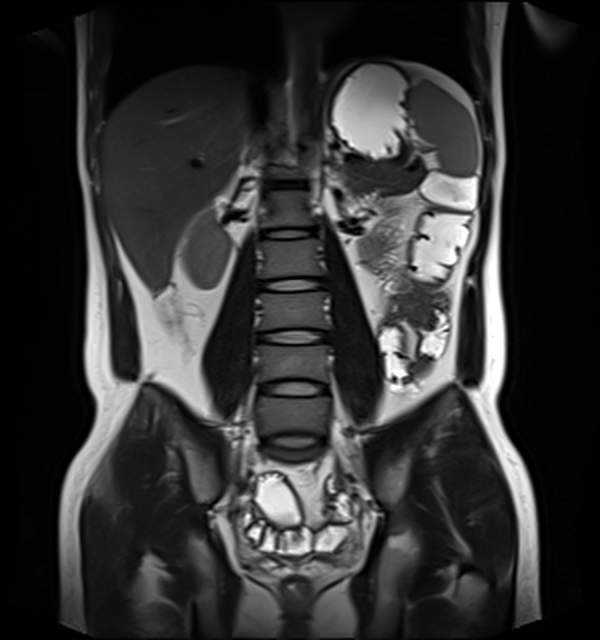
MR enterography, coronal T2-weighted HASTE.
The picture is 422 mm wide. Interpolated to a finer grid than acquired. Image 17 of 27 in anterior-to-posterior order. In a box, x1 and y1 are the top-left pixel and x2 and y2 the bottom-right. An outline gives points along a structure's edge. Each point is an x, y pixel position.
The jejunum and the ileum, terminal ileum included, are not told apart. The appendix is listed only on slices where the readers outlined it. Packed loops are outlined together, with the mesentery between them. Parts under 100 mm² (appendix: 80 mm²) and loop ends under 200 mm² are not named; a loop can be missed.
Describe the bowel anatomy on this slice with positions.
The stomach is seen at box x1=328 y1=60 x2=411 y2=161.
The small intestine (jejunum and ileum) appears in 2 parts: outline 328,474 335,476 339,489 349,492 351,496 351,507 345,520 345,537 333,551 312,551 301,557 284,557 277,553 264,553 246,539 240,527 240,516 246,510 251,510 278,530 295,530 304,524 317,530 325,524 320,512 326,498 330,497 322,485 324,476; outline 388,214 393,214 401,226 403,277 416,286 439,288 447,292 451,300 447,312 447,347 425,375 410,375 414,350 422,332 416,333 401,319 384,317 388,294 382,291 374,275 374,266 388,247 380,231 380,222.
The descending colon appears in 2 parts: box x1=380 y1=318 x2=413 y2=389; box x1=404 y1=170 x2=479 y2=287.
The sigmoid colon appears in 2 parts: box x1=252 y1=470 x2=305 y2=529; box x1=346 y1=514 x2=363 y2=543.
Rectum: box x1=278 y1=572 x2=311 y2=613.